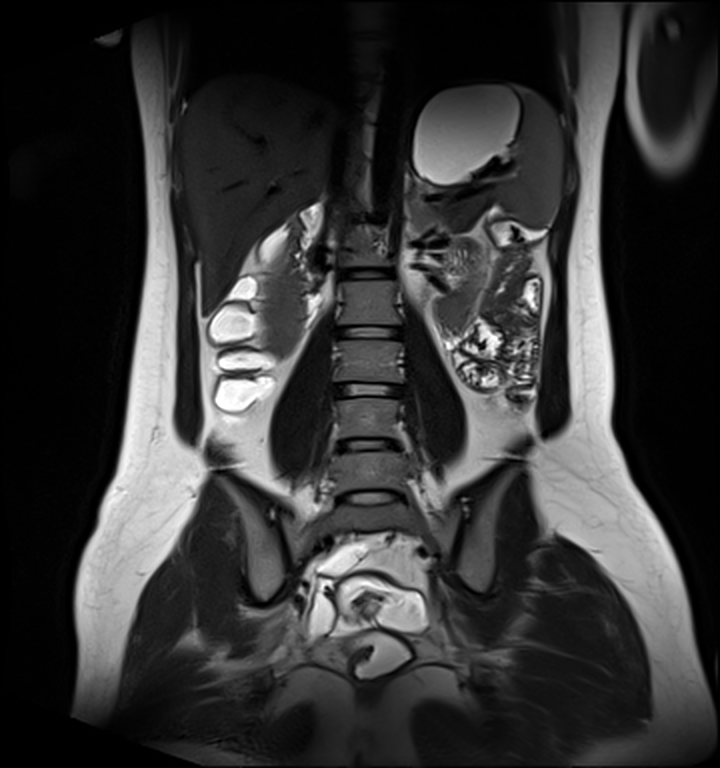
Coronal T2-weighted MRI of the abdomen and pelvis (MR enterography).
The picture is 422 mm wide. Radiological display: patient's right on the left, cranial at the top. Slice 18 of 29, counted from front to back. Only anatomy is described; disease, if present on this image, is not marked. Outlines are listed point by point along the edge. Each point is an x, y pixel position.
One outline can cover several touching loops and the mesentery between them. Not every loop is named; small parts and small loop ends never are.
Seen on this image: the stomach on both sides, the duodenum on the right side, the small bowel on both sides, the ascending colon on the right side, the descending colon on the left side, the sigmoid colon and the rectum.
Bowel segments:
- Stomach: outline 284,222 289,222 291,226 287,249 273,263 258,263 258,242 270,230; outline 470,82 503,82 519,94 523,119 517,139 507,155 494,159 467,183 432,185 410,167 414,118 436,92
- Duodenum: outline 314,200 323,200 325,221 305,255 313,283 321,294 321,307 313,325 308,327 306,306 300,299 298,280 290,269 288,256 298,239 296,212
- Small bowel: outline 350,540 361,540 367,546 367,553 351,571 335,582 333,603 335,611 344,620 363,625 349,635 310,639 306,633 306,616 310,607 306,582 322,558; outline 460,238 479,242 492,256 529,250 533,271 543,282 539,355 533,375 527,381 506,383 493,393 478,393 464,385 442,343 442,326 463,324 466,314 474,309 450,289 442,271 444,252
- Ascending colon: outline 244,274 257,280 253,305 263,322 251,343 273,354 275,365 271,373 275,387 265,399 232,419 212,403 218,370 214,350 206,339 206,324
- Descending colon: outline 492,208 515,218 524,226 547,228 547,233 531,249 500,251 490,243 482,227; outline 532,376 535,378 535,395 529,407 521,413 512,413 506,390 512,384 527,382
- Sigmoid colon: outline 356,570 379,570 404,586 421,590 429,608 429,627 421,635 398,635 371,621 344,619 336,611 334,588 342,576
- Rectum: outline 370,628 405,638 415,650 415,659 385,677 373,681 356,679 348,669 348,652 344,646 348,638